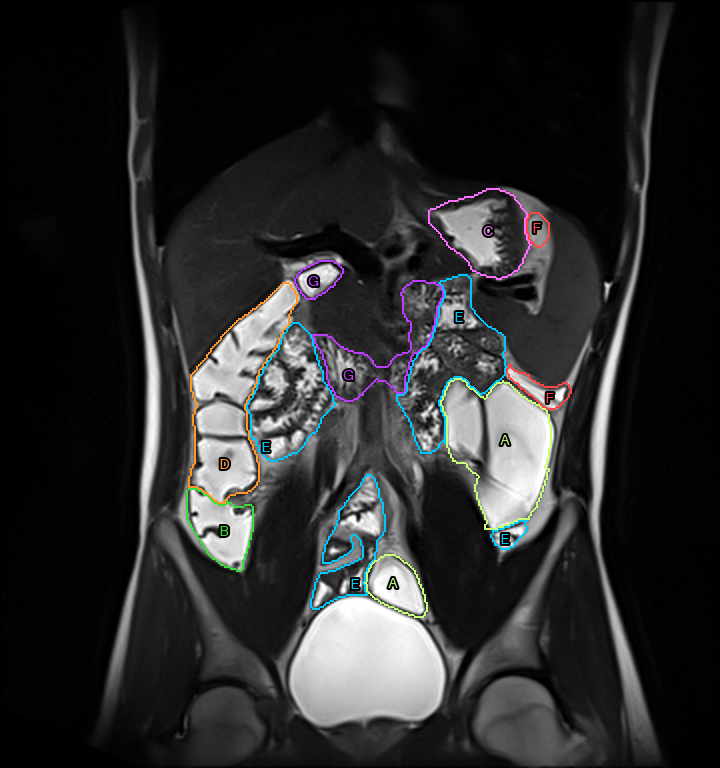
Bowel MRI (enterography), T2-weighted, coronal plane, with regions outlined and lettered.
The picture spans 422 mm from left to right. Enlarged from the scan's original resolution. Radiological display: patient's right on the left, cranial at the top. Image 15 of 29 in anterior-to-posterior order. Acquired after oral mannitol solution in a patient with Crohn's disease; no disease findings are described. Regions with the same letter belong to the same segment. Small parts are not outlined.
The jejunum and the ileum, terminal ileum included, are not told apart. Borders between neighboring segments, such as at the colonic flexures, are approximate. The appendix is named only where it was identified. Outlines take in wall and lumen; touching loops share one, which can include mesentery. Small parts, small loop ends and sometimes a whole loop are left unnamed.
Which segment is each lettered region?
A: sigmoid colon
B: cecum
C: stomach
D: ascending colon
E: small intestine (jejunum and ileum)
F: descending colon
G: duodenum